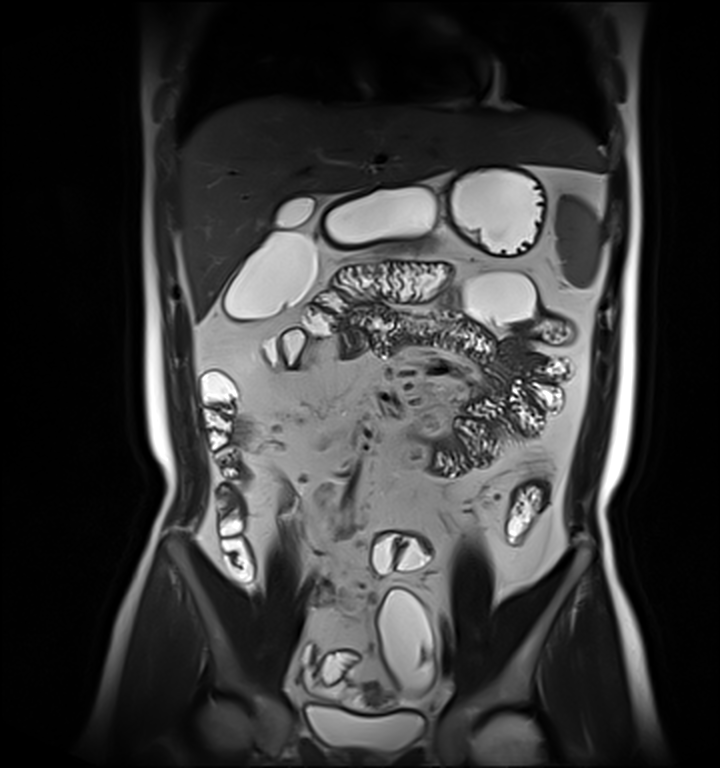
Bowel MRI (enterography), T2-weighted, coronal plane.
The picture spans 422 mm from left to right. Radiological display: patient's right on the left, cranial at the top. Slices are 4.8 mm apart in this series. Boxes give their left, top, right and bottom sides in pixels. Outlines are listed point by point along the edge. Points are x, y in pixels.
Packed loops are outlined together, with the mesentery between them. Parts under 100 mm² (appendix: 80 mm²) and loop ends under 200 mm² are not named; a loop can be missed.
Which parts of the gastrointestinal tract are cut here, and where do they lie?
The slice passes through the stomach, the jejunum/ileum on both sides of the midline, the ascending colon on the patient's right, the transverse colon on both sides of the midline, the descending colon on the patient's left and the sigmoid colon.
The stomach is seen at box left=318, top=164, right=547, bottom=257.
The jejunum/ileum lies in 7 separate regions: outline (206, 368) (223, 370) (235, 380) (239, 390) (235, 419) (249, 418) (249, 425) (259, 430) (257, 437) (247, 440) (245, 449) (237, 450) (253, 474) (243, 490) (249, 510) (245, 535) (257, 562) (253, 589) (228, 575) (218, 545) (214, 488) (220, 482) (228, 488) (230, 484) (210, 457) (204, 422) (200, 419) (202, 402) (196, 399) (196, 380); outline (370, 258) (449, 262) (453, 266) (451, 285) (459, 294) (463, 313) (498, 338) (521, 330) (546, 308) (571, 318) (577, 324) (577, 337) (571, 343) (552, 345) (535, 340) (538, 350) (571, 362) (573, 373) (561, 384) (565, 390) (563, 409) (547, 416) (537, 437) (502, 431) (497, 438) (497, 457) (489, 467) (446, 479) (424, 469) (426, 456) (420, 440) (422, 436) (449, 432) (454, 416) (482, 389) (480, 368) (463, 353) (410, 343) (387, 359) (366, 351) (355, 359) (342, 361) (336, 357) (336, 338) (330, 337) (307, 344) (297, 371) (268, 367) (260, 355) (262, 340) (297, 326) (304, 308) (328, 285) (330, 276) (340, 266), excluding the area inside outline (390, 302) (393, 302) (394, 304) (413, 304) (414, 306) (419, 306) (420, 304) (433, 304) (433, 307) (425, 313) (414, 315) (413, 313) (406, 313) (405, 311) (396, 311) (390, 305); box left=278, top=482, right=303, bottom=517; box left=298, top=642, right=379, bottom=711; box left=306, top=578, right=333, bottom=605; box left=334, top=586, right=363, bottom=617; box left=368, top=530, right=435, bottom=577.
The ascending colon occupies outline (236, 272) (253, 278) (287, 309) (249, 325) (232, 325) (226, 321) (222, 317) (220, 296).
The transverse colon lies in 2 separate regions: outline (276, 228) (299, 230) (313, 238) (319, 248) (315, 285) (299, 303) (287, 307) (253, 277) (238, 271) (238, 266); box left=460, top=268, right=545, bottom=331.
The descending colon is seen at box left=504, top=460, right=553, bottom=547.
The sigmoid colon occupies box left=374, top=586, right=437, bottom=697.